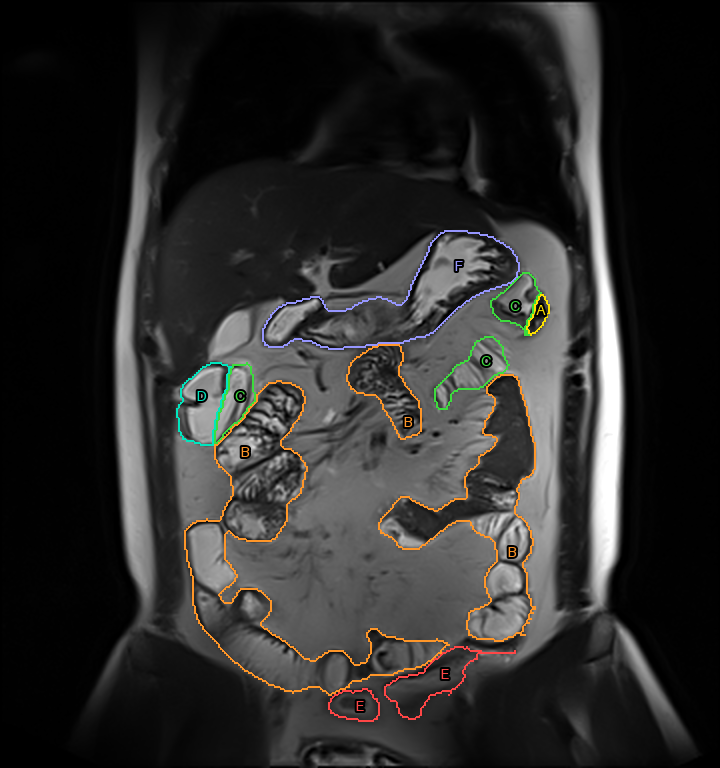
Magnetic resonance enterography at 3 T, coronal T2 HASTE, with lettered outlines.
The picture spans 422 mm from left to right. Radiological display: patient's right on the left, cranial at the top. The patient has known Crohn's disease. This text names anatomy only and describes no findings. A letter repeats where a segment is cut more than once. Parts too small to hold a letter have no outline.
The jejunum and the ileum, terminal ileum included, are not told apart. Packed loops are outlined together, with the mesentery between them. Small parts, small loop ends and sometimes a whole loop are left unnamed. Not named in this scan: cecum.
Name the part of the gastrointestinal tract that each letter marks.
A: descending colon
B: jejunum/ileum
C: transverse colon
D: ascending colon
E: sigmoid colon
F: stomach